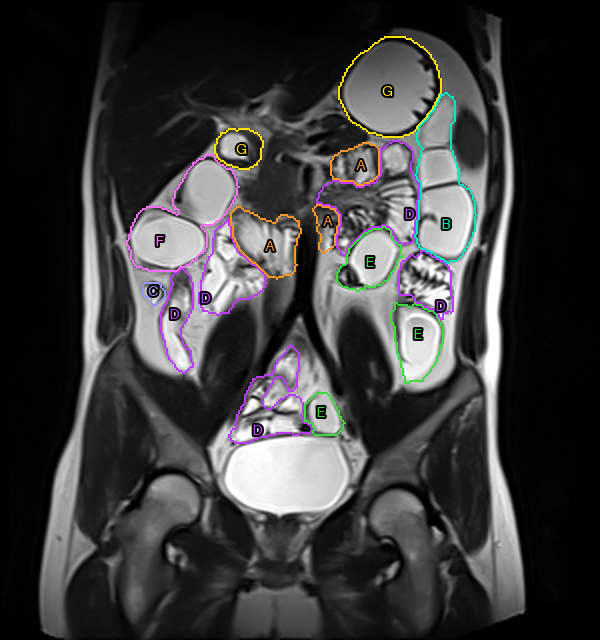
Bowel MRI (enterography), T2-weighted, coronal plane, with lettered outlines.
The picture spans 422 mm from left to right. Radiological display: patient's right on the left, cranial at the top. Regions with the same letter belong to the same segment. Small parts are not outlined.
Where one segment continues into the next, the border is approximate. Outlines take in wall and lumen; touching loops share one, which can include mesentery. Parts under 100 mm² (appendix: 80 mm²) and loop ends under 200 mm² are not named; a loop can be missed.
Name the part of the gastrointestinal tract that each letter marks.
A: duodenum
B: descending colon
C: cecum
D: small intestine
E: sigmoid colon
F: ascending colon
G: stomach